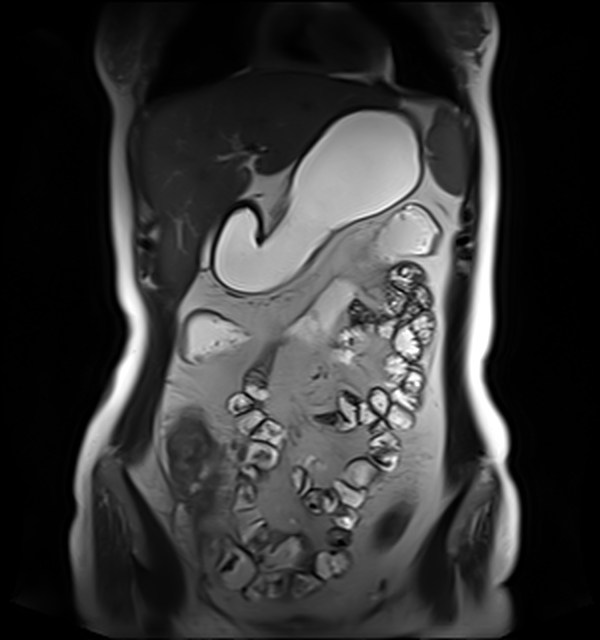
Magnetic resonance enterography at 3 T, coronal T2 HASTE.
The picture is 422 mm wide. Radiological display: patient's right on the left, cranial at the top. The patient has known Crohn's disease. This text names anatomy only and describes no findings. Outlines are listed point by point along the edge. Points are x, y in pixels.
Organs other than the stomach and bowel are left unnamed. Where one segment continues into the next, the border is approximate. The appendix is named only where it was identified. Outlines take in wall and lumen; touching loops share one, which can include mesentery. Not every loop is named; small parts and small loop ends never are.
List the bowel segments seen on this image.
This slice shows the stomach on both sides, the small intestine on both sides, the cecum on the right side, the ascending colon on the right side, the transverse colon on both sides and the sigmoid colon on the left side.
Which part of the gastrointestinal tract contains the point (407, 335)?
Small intestine.
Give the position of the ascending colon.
Outline (188, 406) (201, 410) (203, 423) (215, 442) (209, 453) (189, 445) (178, 445) (166, 435) (166, 428) (175, 424) (180, 419) (182, 410).
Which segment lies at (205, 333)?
Transverse colon.